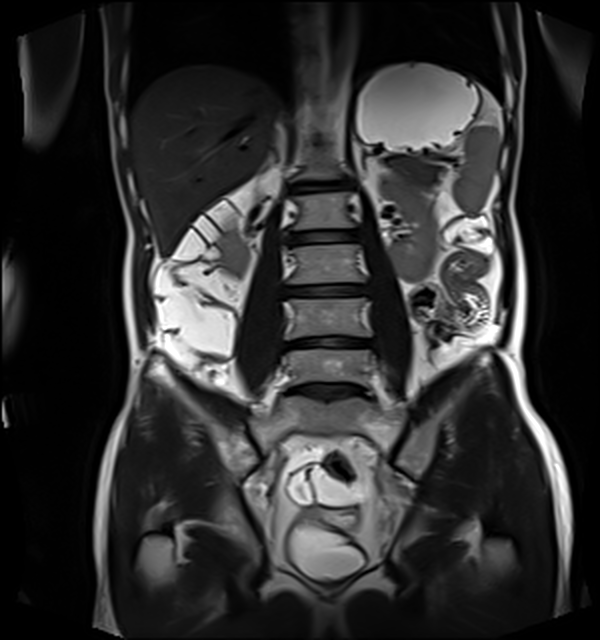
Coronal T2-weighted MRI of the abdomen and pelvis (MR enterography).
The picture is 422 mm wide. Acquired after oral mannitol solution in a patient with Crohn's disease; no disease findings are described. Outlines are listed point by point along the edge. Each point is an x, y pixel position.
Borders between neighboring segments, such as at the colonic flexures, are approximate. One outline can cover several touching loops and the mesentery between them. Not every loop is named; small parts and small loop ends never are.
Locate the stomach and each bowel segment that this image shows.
Seen on this image: the stomach to the left of the midline, the small intestine (jejunum and ileum) on both sides of the midline, the cecum to the right of the midline, the ascending colon to the right of the midline, the descending colon to the left of the midline, the sigmoid colon and the rectum.
The stomach occupies outline 404,60 435,62 465,74 477,84 481,92 479,113 453,147 400,155 372,149 358,141 352,127 352,104 358,88 376,68.
Small intestine (jejunum and ileum), 3 separate parts: outline 204,362 227,362 235,370 235,379 229,385 210,385 205,379 198,379 194,370; outline 300,464 323,466 328,474 342,482 363,478 369,484 369,497 357,507 298,505 286,495 284,484 288,474; outline 454,250 469,250 489,262 489,269 481,278 489,294 489,319 477,331 469,333 445,323 422,327 410,315 410,290 435,282 442,260.
The cecum occupies outline 216,302 225,302 237,312 237,355 231,361 204,361 193,373 182,373 166,359 158,336 172,326 183,326 202,304.
The ascending colon occupies outline 252,178 257,180 255,189 259,195 243,216 243,227 239,231 226,231 217,242 217,265 239,284 237,307 225,301 202,301 183,325 172,325 160,333 152,293 158,264 172,255 186,228 202,210 215,206 226,194 245,186.
Descending colon, 2 separate parts: outline 432,324 445,324 463,332 473,340 473,351 455,365 432,365 426,359 424,339 424,328; outline 438,192 449,194 466,214 485,214 489,218 495,238 495,253 491,259 482,259 469,249 454,249 446,245 434,217 434,198.
The sigmoid colon is seen at outline 330,450 343,454 353,466 357,477 351,481 342,481 328,473 323,465 310,463 321,462.
The rectum lies at outline 304,506 319,506 326,510 361,506 361,523 353,537 365,548 369,561 359,573 333,589 312,583 282,557 282,532 292,516.